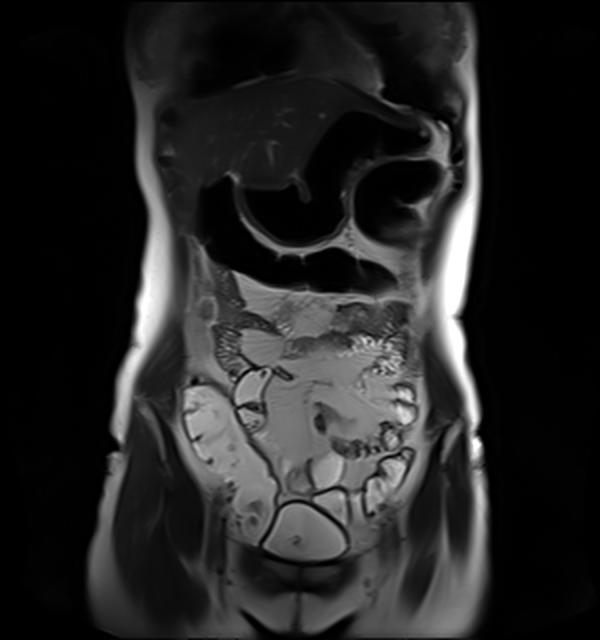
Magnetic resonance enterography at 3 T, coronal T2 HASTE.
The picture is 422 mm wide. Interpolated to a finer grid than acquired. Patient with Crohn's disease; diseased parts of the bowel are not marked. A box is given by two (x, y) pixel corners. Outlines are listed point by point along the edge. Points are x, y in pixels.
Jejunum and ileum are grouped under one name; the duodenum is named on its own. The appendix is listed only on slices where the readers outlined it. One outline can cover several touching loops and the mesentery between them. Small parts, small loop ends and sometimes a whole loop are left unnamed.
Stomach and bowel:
- Stomach: outline (352, 108) (369, 110) (392, 120) (419, 120) (431, 130) (431, 145) (421, 155) (380, 159) (358, 175) (347, 194) (347, 223) (333, 239) (307, 247) (284, 247) (274, 243) (244, 217) (238, 201) (240, 188) (279, 186) (284, 182) (299, 184) (300, 170) (318, 138) (336, 116)
- Small bowel: outline (216, 268) (233, 274) (245, 300) (245, 309) (266, 320) (272, 317) (278, 304) (291, 300) (295, 304) (294, 336) (317, 338) (327, 332) (332, 327) (338, 304) (385, 304) (397, 300) (409, 306) (405, 326) (409, 334) (409, 353) (405, 369) (393, 375) (370, 377) (363, 391) (356, 387) (356, 382) (362, 370) (371, 366) (380, 355) (375, 349) (340, 353) (329, 345) (318, 345) (301, 357) (288, 359) (284, 357) (285, 337) (259, 329) (241, 332) (241, 353) (248, 360) (258, 366) (281, 366) (293, 374) (291, 381) (274, 377) (263, 392) (267, 408) (267, 441) (261, 444) (261, 449) (271, 462) (281, 491) (275, 496) (275, 505) (269, 515) (257, 527) (247, 531) (240, 529) (232, 519) (228, 490) (210, 471) (219, 470) (244, 437) (234, 404) (228, 397) (232, 382) (214, 357) (212, 326) (218, 317) (218, 304) (212, 293) (212, 272); outline (402, 380) (413, 384) (419, 413) (417, 419) (403, 430) (403, 441) (395, 451) (382, 451) (363, 459) (346, 459) (341, 481) (333, 487) (316, 491) (311, 497) (294, 495) (286, 489) (286, 468) (301, 466) (308, 458) (325, 454) (330, 449) (332, 438) (369, 440) (377, 436) (380, 422) (394, 419) (388, 390); box (314, 402)-(341, 433)
- Cecum: outline (224, 398) (229, 398) (233, 404) (243, 437) (229, 457) (221, 462) (219, 469) (212, 469) (209, 463) (200, 461) (190, 449) (180, 423) (180, 414) (209, 414)
- Ascending colon: box (180, 374)-(227, 413)
- Transverse colon: outline (224, 176) (229, 176) (233, 182) (233, 203) (239, 219) (262, 244) (280, 254) (307, 254) (326, 246) (337, 246) (356, 258) (373, 260) (385, 266) (395, 276) (395, 285) (381, 295) (280, 289) (266, 287) (214, 263) (196, 237) (194, 210) (200, 188); box (352, 160)-(443, 245)
- Descending colon: box (374, 446)-(415, 505)
- Sigmoid colon: outline (372, 472) (377, 499) (385, 506) (375, 517) (366, 519) (361, 515) (354, 515) (349, 523) (340, 523) (312, 503) (312, 496) (316, 492) (334, 486) (343, 486) (350, 492) (359, 490)